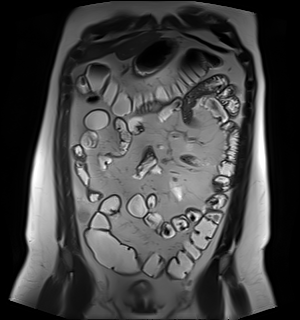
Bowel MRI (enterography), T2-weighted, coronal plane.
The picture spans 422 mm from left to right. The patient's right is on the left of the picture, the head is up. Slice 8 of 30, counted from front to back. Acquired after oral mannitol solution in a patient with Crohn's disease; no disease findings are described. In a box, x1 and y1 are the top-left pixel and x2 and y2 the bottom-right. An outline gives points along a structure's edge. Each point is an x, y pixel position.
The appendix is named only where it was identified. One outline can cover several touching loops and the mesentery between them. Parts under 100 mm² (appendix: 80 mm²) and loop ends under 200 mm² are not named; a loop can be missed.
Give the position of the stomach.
Box x1=132 y1=37 x2=178 y2=78.
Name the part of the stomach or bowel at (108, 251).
Sigmoid colon.
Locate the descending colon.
Outline 207,211 221,211 223,215 207,247 201,251 201,255 192,263 191,259 182,249 183,244 189,239 194,226.
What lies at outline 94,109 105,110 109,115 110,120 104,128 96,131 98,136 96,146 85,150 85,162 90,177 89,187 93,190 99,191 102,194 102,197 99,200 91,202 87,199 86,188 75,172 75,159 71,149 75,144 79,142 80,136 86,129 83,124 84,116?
Small intestine.
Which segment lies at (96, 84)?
Transverse colon.
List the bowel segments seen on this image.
The slice passes through the stomach, the small intestine on both sides of the midline, the transverse colon on both sides of the midline, the descending colon on the patient's left and the sigmoid colon on both sides of the midline.